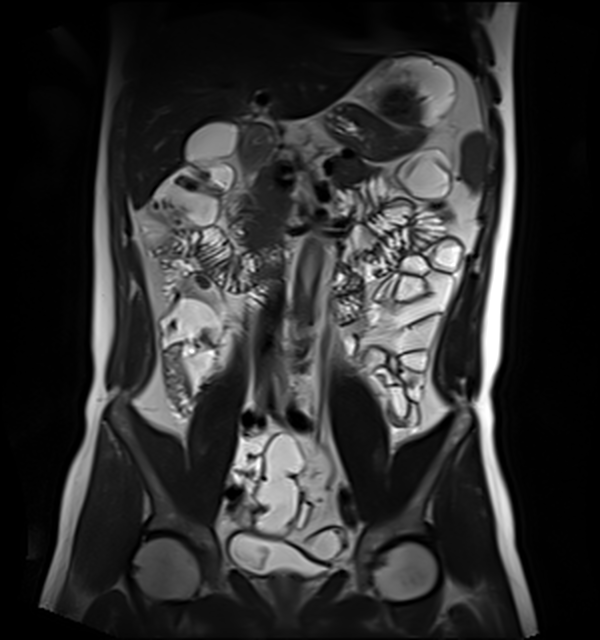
Coronal T2-weighted MRI of the abdomen and pelvis (MR enterography).
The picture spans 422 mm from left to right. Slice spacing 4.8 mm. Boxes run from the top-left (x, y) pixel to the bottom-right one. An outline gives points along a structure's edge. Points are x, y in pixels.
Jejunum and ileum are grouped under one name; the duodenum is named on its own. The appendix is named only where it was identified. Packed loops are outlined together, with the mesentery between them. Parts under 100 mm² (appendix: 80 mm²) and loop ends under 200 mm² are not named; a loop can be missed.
The slice passes through the stomach on both sides, the duodenum, the small intestine on both sides, the cecum on the right side, the ascending colon on the right side, the transverse colon on the left side, the descending colon on the left side and the sigmoid colon.
Stomach and bowel:
- Stomach: box (238, 124) to (277, 159); box (324, 82) to (431, 161)
- Duodenum: box (260, 244) to (291, 267); box (332, 192) to (351, 217)
- Small intestine: outline 236,192 247,194 251,205 243,218 245,233 233,242 235,253 255,248 263,256 263,263 251,275 254,288 261,288 264,284 269,286 265,303 250,313 245,299 234,299 222,293 220,284 203,271 188,273 175,290 175,301 168,303 162,293 162,270 152,255 152,248 172,228 205,228 217,224 225,230 228,223 226,206; outline 174,342 181,344 179,369 183,372 187,393 195,398 193,413 185,423 174,421 172,414 166,409 164,382 160,379 160,356; outline 240,416 241,427 246,434 257,436 264,430 269,434 267,451 257,468 257,515 247,527 234,523 236,514 248,499 246,488 234,483 226,491 226,474 234,467 234,442 240,431; outline 376,174 399,182 414,202 423,202 426,208 439,214 445,220 447,233 459,238 463,244 463,255 455,274 455,289 429,346 431,361 421,382 423,395 419,423 409,427 398,427 392,421 392,392 366,375 360,365 360,356 357,359 348,357 342,343 346,334 355,332 359,334 360,354 366,344 389,350 398,328 387,315 373,327 361,319 340,327 330,307 330,280 340,263 342,244 356,225 352,213 352,190 356,184, minus the area inside outline 372,282 377,282 377,285 366,307 366,286
- Cecum: outline 198,342 213,348 217,356 217,369 211,379 199,388 199,393 192,397 188,393 184,372 180,369 180,348 186,344 195,346
- Ascending colon: box (148, 162) to (237, 227); outline 192,272 203,272 217,282 227,306 227,325 219,338 217,351 203,341 195,345 174,341 169,347 160,349 158,318 168,309 168,304 176,301 180,282
- Transverse colon: outline 408,56 427,56 447,66 457,82 455,93 434,93 422,99 420,88 412,85 407,77 402,77 375,97 356,95 358,86 369,80 390,58
- Descending colon: outline 428,148 441,148 451,160 451,191 445,198 447,207 453,212 453,219 449,221 427,201 412,197 394,177 394,168 402,160; box (420, 92) to (455, 127)
- Sigmoid colon: box (252, 432) to (311, 539); box (304, 524) to (347, 563)